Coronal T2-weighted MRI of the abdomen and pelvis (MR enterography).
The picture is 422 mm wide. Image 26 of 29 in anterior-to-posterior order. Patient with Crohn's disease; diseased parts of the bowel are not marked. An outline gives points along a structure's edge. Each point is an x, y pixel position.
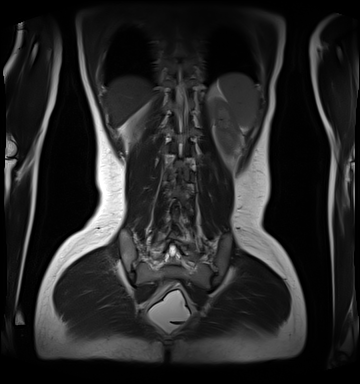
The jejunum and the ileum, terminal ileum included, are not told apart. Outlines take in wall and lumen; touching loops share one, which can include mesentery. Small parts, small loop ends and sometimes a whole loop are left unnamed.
{"rectum": "outline (174, 288) (178, 288) (183, 292) (191, 314) (185, 323) (181, 324) (168, 334) (147, 318) (146, 311) (150, 305)"}